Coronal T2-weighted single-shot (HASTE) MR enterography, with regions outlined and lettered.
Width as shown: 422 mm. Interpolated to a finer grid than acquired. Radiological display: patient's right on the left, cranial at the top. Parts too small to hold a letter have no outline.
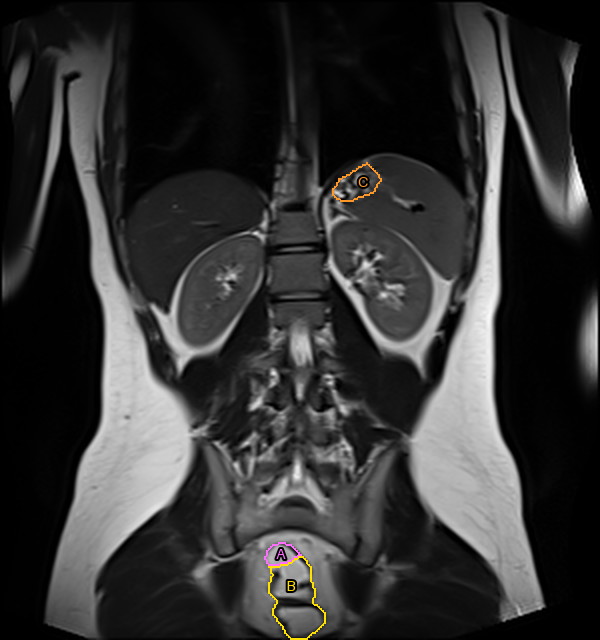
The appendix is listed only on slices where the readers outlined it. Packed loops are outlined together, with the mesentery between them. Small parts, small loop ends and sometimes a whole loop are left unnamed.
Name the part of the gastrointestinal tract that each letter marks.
A: sigmoid colon
B: rectum
C: stomach